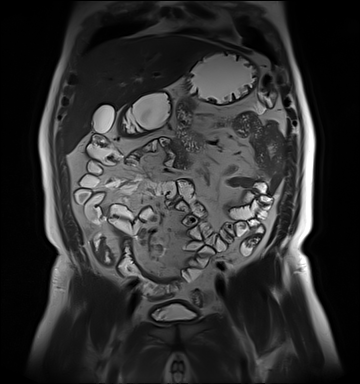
Bowel MRI (enterography), T2-weighted, coronal plane.
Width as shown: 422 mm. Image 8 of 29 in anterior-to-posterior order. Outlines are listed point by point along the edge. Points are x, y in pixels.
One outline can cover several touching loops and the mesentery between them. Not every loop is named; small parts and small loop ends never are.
Stomach, 2 separate parts: outline (156, 90) (165, 90) (171, 96) (172, 113) (167, 123) (151, 133) (138, 137) (125, 138) (119, 136) (115, 125) (122, 108) (138, 96); outline (224, 48) (241, 53) (255, 62) (259, 68) (259, 78) (255, 87) (246, 97) (232, 104) (217, 105) (201, 101) (196, 96) (188, 96) (184, 83) (185, 76) (191, 66) (198, 57) (198, 60) (211, 52).
Small intestine, 3 separate parts: outline (245, 110) (251, 111) (258, 116) (262, 124) (269, 118) (276, 119) (280, 123) (280, 131) (287, 139) (286, 172) (272, 194) (272, 202) (265, 218) (252, 229) (246, 238) (236, 238) (233, 242) (228, 244) (226, 250) (211, 254) (211, 262) (192, 281) (181, 281) (180, 288) (175, 296) (173, 292) (169, 292) (163, 294) (148, 293) (146, 297) (144, 297) (140, 285) (132, 279) (120, 275) (117, 271) (115, 263) (118, 262) (122, 251) (112, 231) (112, 227) (106, 221) (103, 221) (101, 226) (93, 222) (85, 214) (84, 207) (75, 201) (73, 193) (79, 187) (78, 181) (81, 176) (87, 172) (87, 161) (93, 159) (102, 168) (102, 172) (98, 176) (99, 183) (91, 191) (104, 191) (106, 197) (102, 203) (104, 206) (107, 208) (113, 203) (122, 203) (129, 207) (134, 214) (138, 214) (141, 209) (148, 205) (155, 209) (154, 215) (147, 219) (143, 228) (133, 240) (132, 250) (137, 264) (145, 271) (147, 270) (161, 278) (162, 276) (179, 276) (178, 271) (183, 267) (185, 259) (192, 255) (181, 248) (184, 243) (191, 239) (188, 235) (185, 235) (185, 227) (180, 221) (186, 213) (175, 208) (167, 208) (161, 194) (148, 196) (139, 190) (130, 195) (120, 193) (106, 186) (104, 180) (110, 174) (112, 177) (118, 176) (123, 179) (128, 179) (138, 172) (151, 178) (176, 182) (182, 177) (190, 178) (199, 196) (198, 199) (209, 209) (209, 215) (205, 220) (217, 233) (222, 224) (231, 221) (225, 216) (226, 211) (245, 203) (242, 199) (243, 192) (232, 187) (225, 181) (225, 178) (234, 176) (259, 178) (260, 166) (254, 158) (254, 148) (248, 141) (249, 137) (242, 138) (233, 129) (234, 117); outline (98, 232) (102, 237) (105, 237) (105, 242) (115, 259) (115, 261) (113, 260) (113, 264) (109, 267) (97, 263) (92, 252) (90, 244) (90, 242) (92, 241) (91, 238); outline (179, 96) (187, 96) (195, 101) (195, 106) (192, 109) (192, 118) (187, 124) (190, 129) (201, 132) (204, 138) (201, 151) (189, 153) (188, 161) (193, 162) (192, 165) (182, 170) (167, 167) (164, 164) (165, 153) (161, 146) (157, 151) (150, 151) (140, 156) (139, 163) (135, 166) (124, 163) (125, 154) (128, 154) (137, 148) (141, 148) (149, 139) (157, 138) (162, 135) (181, 134) (176, 130) (177, 120) (174, 116) (175, 103).
Transverse colon, 2 separate parts: outline (95, 132) (106, 136) (122, 151) (124, 156) (115, 166) (106, 167) (100, 162) (84, 154) (84, 148); outline (265, 71) (270, 74) (272, 81) (278, 90) (277, 102) (274, 109) (257, 115) (251, 110) (251, 108) (257, 98) (256, 93) (259, 88) (259, 79).
Sigmoid colon, 3 separate parts: outline (169, 293) (173, 293) (174, 296) (172, 296) (169, 299) (161, 300) (158, 302) (149, 301) (147, 298) (148, 294) (163, 295); outline (195, 288) (199, 288) (202, 291) (209, 289) (213, 294) (213, 300) (203, 307) (198, 307) (192, 302) (192, 298) (189, 295) (190, 291); outline (260, 222) (265, 226) (265, 233) (253, 253) (247, 257) (244, 257) (239, 252) (240, 242) (243, 239) (246, 239).